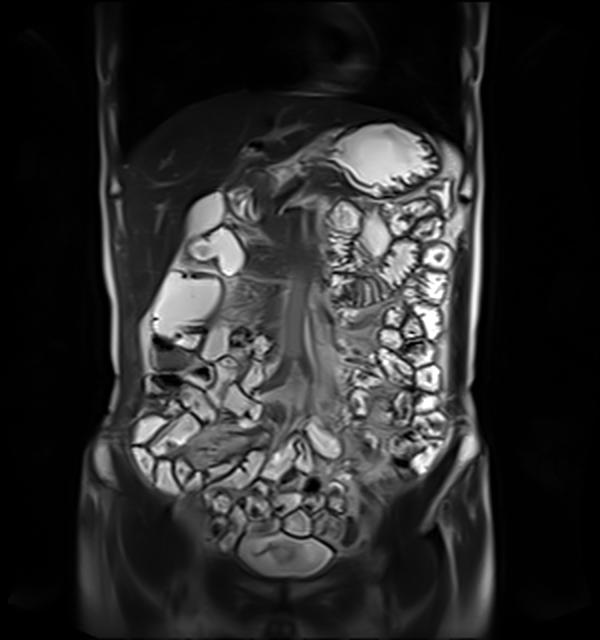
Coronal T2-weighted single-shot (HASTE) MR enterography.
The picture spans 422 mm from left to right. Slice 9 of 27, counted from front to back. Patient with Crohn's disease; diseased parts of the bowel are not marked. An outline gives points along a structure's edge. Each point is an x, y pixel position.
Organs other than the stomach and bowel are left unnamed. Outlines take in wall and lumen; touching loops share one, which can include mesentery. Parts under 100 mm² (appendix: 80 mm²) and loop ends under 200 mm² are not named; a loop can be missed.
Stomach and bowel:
- Stomach: outline 242,186 251,186 255,190 257,207 261,213 250,215 242,209 240,194 236,191 236,188; outline 372,120 395,120 431,134 437,140 441,158 435,175 407,193 372,197 362,193 335,165 324,159 324,152 336,136
- Duodenum: outline 230,188 235,188 235,191 239,194 239,205 241,206 241,209 250,216 252,214 263,214 261,221 258,221 257,223 240,221 230,213 230,208 228,207 228,190; outline 344,198 361,206 359,221 363,231 357,237 347,233 334,233 320,223 322,210
- Small intestine (jejunum and ileum): outline 418,196 439,200 439,215 447,220 445,239 453,248 447,293 441,304 443,333 437,340 437,363 443,374 443,405 447,414 441,449 435,452 423,471 414,469 411,455 407,459 399,455 390,459 386,440 396,430 380,421 378,408 374,407 365,425 381,440 379,457 368,457 362,438 353,429 344,429 337,434 343,442 343,455 339,459 351,460 355,468 353,477 347,482 347,509 343,514 345,533 339,540 341,545 315,537 290,537 281,531 252,531 241,538 233,551 220,551 210,529 210,512 199,493 184,493 177,497 162,493 138,471 130,455 132,424 142,415 146,402 148,410 163,412 182,376 192,368 204,362 217,362 237,348 237,345 228,343 226,336 240,326 249,328 252,334 261,332 273,342 269,355 277,360 277,371 263,384 261,401 281,404 285,419 281,423 274,423 267,417 261,420 261,425 271,430 269,451 277,448 292,430 301,430 312,414 329,422 346,389 346,384 340,379 344,359 340,344 354,358 361,358 377,348 376,334 386,304 362,307 347,323 338,319 328,303 324,287 324,256 330,243 324,228 334,234 359,236 357,243 372,258 383,258 398,234 384,221 380,213 382,206 395,206 394,200 409,202, not counting the area inside outline 386,386 395,386 397,389 393,393 386,393, outline 218,422 235,424 242,434 251,436 251,443 245,451 230,453 223,459 198,469 180,450 206,426 213,426, outline 318,458 326,464 337,463 329,468 329,479 325,484 325,489 320,487 319,491 315,493 306,493 304,482 316,471 and outline 234,492 245,492 245,493 243,495 240,495 239,497 234,497
- Cecum: outline 160,392 171,392 165,409 148,409 148,396
- Ascending colon: outline 154,336 173,340 197,357 195,363 182,371 179,377 163,378 166,386 177,384 175,389 148,395 144,389 144,378 152,371 150,356 154,351
- Transverse colon: outline 220,224 227,224 237,232 247,257 239,273 223,278 225,297 221,315 233,324 233,329 225,336 231,349 223,357 206,363 173,339 154,335 152,308 158,286 182,253 184,244 211,232; outline 368,212 377,212 391,234 391,241 381,257 372,257 358,241 364,231 364,214
- Descending colon: outline 448,178 455,182 455,191 451,202 451,215 444,219 440,215 440,200 430,197 426,190 430,186 443,188
- Sigmoid colon: outline 312,476 321,480 321,487 315,493 306,493 304,482; outline 346,518 353,518 357,522 357,531 359,532 359,535 349,547 344,547 340,543 344,534 348,531 346,529; outline 396,456 403,458 417,474 417,477 410,477 404,483 392,465 392,460